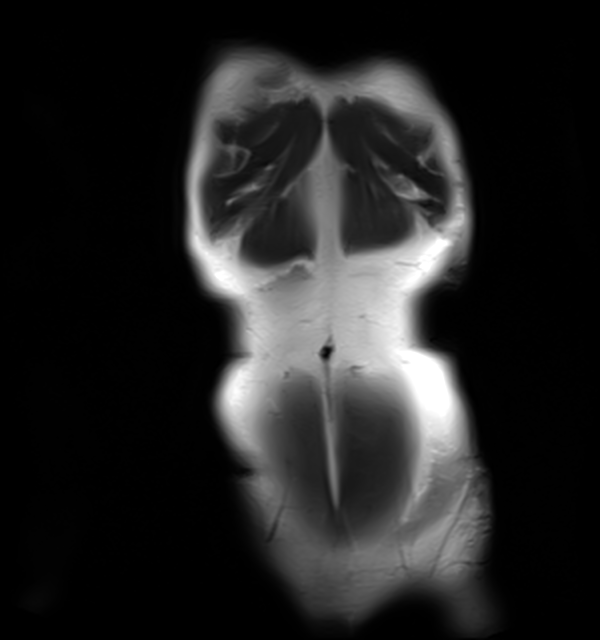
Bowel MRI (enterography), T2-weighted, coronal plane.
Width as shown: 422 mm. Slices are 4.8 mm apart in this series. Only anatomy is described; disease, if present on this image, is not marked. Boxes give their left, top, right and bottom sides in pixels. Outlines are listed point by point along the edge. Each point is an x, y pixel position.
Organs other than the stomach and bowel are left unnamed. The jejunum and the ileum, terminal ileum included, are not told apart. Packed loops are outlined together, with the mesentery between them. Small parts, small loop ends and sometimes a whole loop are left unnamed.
This image shows no part of the stomach, small intestine, colon or rectum.